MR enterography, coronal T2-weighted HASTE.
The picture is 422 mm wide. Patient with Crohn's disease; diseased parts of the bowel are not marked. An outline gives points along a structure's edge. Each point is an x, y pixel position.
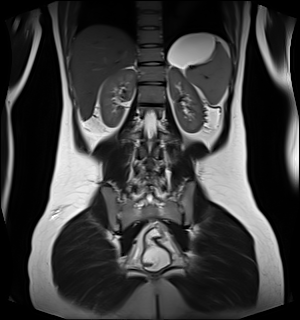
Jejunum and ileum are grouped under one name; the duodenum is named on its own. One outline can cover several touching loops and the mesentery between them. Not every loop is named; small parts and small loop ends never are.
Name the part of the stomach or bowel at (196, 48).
Stomach.
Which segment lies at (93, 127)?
Ascending colon.
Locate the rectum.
Outline (152, 227) (157, 227) (164, 232) (164, 237) (158, 240) (170, 251) (172, 259) (172, 262) (168, 266) (157, 272) (145, 270) (140, 260) (140, 256) (143, 250) (143, 235).
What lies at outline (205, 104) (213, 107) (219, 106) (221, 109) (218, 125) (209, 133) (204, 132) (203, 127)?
Descending colon.
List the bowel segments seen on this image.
This slice shows the stomach to the left of the midline, the ascending colon to the right of the midline, the descending colon to the left of the midline and the rectum.